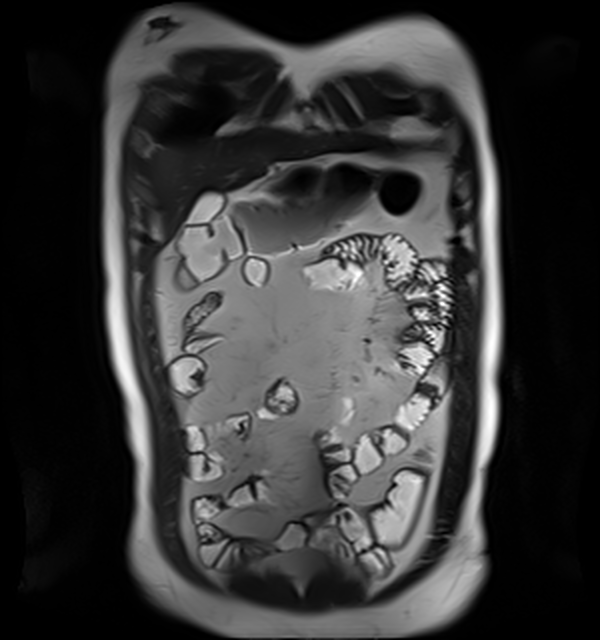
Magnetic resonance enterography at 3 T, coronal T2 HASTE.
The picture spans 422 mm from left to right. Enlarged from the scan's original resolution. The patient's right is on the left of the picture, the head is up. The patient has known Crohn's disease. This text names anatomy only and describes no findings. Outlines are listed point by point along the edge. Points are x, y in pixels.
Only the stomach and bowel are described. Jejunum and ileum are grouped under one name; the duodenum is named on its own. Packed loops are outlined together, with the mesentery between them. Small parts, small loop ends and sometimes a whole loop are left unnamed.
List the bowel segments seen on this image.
The slice passes through the stomach, the jejunum/ileum on both sides of the midline, the ascending colon to the right of the midline, the transverse colon on both sides of the midline and the sigmoid colon to the left of the midline.
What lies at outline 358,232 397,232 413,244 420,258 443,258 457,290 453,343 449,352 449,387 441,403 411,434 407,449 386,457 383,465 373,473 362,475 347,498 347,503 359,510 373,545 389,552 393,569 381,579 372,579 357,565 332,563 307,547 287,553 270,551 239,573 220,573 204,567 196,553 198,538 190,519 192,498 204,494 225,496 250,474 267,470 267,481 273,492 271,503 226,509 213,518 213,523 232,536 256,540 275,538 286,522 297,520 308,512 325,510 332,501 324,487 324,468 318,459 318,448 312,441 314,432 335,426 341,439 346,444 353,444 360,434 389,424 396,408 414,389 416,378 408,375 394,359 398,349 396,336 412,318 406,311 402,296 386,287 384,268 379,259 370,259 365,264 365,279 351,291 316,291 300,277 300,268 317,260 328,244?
Jejunum/ileum.
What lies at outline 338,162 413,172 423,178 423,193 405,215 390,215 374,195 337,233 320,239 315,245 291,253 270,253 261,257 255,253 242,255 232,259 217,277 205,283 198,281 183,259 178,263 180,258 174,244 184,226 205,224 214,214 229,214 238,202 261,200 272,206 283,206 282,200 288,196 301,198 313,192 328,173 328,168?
Transverse colon.
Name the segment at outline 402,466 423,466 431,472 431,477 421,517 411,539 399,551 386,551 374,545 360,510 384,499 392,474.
Sigmoid colon.
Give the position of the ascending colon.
Outline 182,260 199,282 195,289 187,293 180,293 172,287 172,270.